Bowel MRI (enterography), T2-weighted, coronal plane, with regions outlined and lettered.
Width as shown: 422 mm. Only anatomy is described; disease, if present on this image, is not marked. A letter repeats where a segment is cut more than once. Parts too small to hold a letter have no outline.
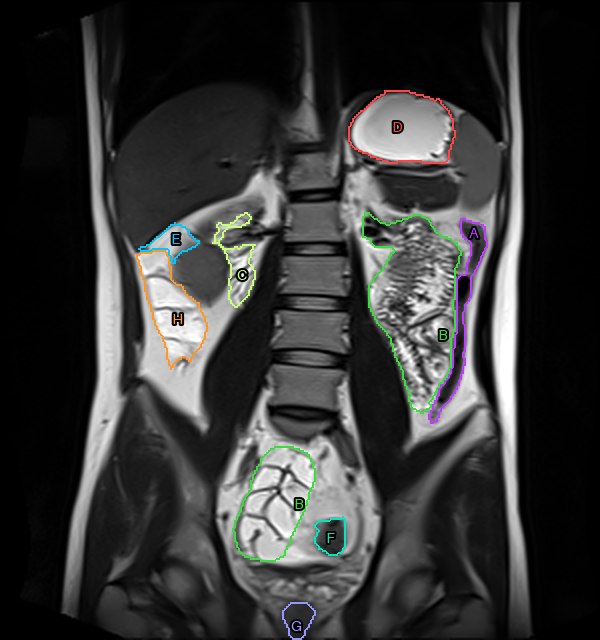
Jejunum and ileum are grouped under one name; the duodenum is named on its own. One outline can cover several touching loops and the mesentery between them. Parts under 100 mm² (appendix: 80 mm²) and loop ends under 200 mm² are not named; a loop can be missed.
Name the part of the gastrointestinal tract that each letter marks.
A: descending colon
B: small intestine
C: duodenum
D: stomach
E: transverse colon
F: sigmoid colon
G: rectum
H: ascending colon